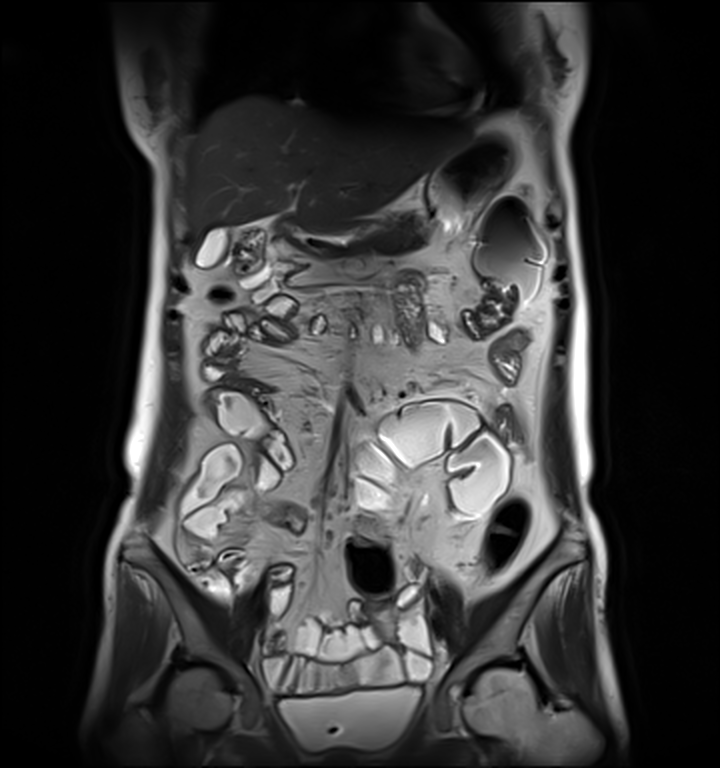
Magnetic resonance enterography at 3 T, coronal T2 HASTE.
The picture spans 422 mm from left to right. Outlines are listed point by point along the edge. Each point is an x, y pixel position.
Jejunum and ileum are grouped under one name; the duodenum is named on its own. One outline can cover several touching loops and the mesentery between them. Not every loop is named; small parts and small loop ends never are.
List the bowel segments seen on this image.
This slice shows the stomach on both sides, the small intestine (jejunum and ileum) on both sides, the transverse colon on both sides, the descending colon on the left side and the sigmoid colon.
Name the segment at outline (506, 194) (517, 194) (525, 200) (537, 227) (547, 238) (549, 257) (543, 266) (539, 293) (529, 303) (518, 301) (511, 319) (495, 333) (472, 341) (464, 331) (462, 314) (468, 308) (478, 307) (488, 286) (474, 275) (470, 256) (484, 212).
Transverse colon.
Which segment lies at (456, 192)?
Stomach.
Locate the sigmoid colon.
Outline (430, 398) (457, 400) (477, 410) (485, 422) (483, 429) (511, 448) (515, 456) (513, 481) (489, 513) (466, 519) (448, 509) (445, 455) (417, 469) (400, 467) (391, 488) (391, 511) (381, 514) (397, 564) (397, 585) (389, 601) (370, 601) (350, 585) (344, 559) (346, 538) (360, 513) (354, 501) (354, 452) (360, 444) (374, 439) (382, 416) (408, 402); outline (486, 526) (529, 528) (513, 563) (493, 577) (486, 575) (480, 565) (480, 544).
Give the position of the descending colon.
Outline (500, 498) (523, 498) (531, 506) (531, 525) (488, 525) (490, 512).
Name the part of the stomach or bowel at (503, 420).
Small intestine (jejunum and ileum).